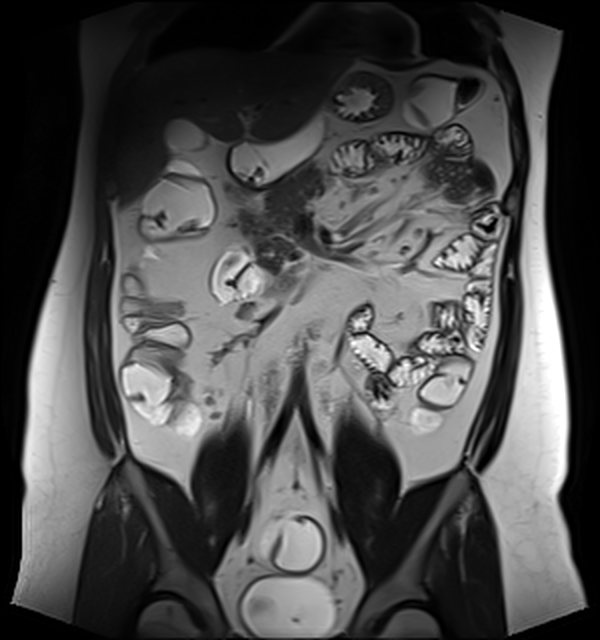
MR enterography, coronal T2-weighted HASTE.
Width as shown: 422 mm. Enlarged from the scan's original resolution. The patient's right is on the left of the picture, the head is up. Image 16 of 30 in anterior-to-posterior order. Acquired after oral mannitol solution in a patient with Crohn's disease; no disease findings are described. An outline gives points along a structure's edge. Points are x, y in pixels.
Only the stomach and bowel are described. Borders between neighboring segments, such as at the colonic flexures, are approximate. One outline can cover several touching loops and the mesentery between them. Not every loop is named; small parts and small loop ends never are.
Stomach, 2 separate parts: outline 316,116 321,116 325,122 325,139 319,151 273,185 261,191 248,191 226,171 226,150 232,144 240,140 275,142 293,134; outline 354,70 377,72 393,86 395,101 387,115 365,123 354,123 332,113 332,92 342,78.
The duodenum occupies outline 282,274 295,276 297,285 287,293 270,293 268,288 272,278.
Small intestine, 2 separate parts: outline 230,248 247,250 251,259 263,268 265,283 247,299 222,305 208,289 208,274 218,256; outline 446,122 457,122 469,130 475,157 483,160 495,176 495,199 505,218 493,268 491,321 485,345 479,353 450,353 442,357 427,379 395,392 395,407 389,413 376,415 364,401 368,370 350,351 342,335 346,318 356,306 369,302 375,310 369,331 385,342 396,358 405,356 408,346 422,332 432,329 430,304 462,299 468,276 436,269 432,258 450,240 468,231 468,218 459,205 446,201 437,189 428,187 422,173 423,159 390,165 363,177 344,177 330,171 330,154 346,140 367,140 390,130 431,132.
The cecum is seen at outline 172,396 179,398 177,403 180,406 191,402 201,410 203,423 197,433 180,435 171,423 152,425 140,417 128,403 128,400 134,398 143,398 144,402 165,402.
The ascending colon appears in 2 parts: outline 126,272 133,272 143,282 145,295 150,300 179,302 183,306 179,319 191,332 189,347 169,368 173,395 165,401 144,401 143,397 126,399 120,389 118,368 132,347 132,336 120,323 120,278; outline 148,210 177,220 199,233 171,241 150,243 142,239 136,229 140,212.
Transverse colon, 2 separate parts: outline 172,160 187,160 195,164 211,186 217,215 205,231 196,231 151,209 140,211 146,188 164,175; outline 424,72 446,76 473,74 485,82 485,89 475,103 437,127 410,125 402,117 406,88 414,76.
Descending colon: outline 454,354 469,356 475,362 473,375 459,401 443,412 441,425 431,431 420,431 410,421 412,410 420,403 416,390 442,360.
The sigmoid colon lies at outline 294,514 315,518 325,530 325,557 307,575 288,575 276,569 258,549 260,532 268,520.